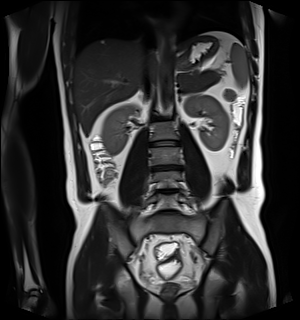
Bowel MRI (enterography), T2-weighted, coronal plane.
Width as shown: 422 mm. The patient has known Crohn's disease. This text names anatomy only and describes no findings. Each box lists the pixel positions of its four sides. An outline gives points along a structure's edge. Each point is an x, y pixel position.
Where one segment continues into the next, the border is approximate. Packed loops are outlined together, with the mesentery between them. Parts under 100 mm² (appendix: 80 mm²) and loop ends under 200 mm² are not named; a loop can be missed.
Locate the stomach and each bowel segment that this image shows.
The stomach lies at outline (203, 35) (211, 35) (218, 40) (219, 47) (217, 52) (196, 67) (186, 70) (177, 69) (177, 58) (183, 54) (199, 37).
The cecum occupies box left=96, top=170, right=117, bottom=188.
The ascending colon lies at outline (94, 135) (98, 135) (101, 138) (105, 150) (111, 157) (110, 161) (114, 162) (116, 165) (115, 169) (104, 169) (98, 171) (94, 168) (92, 154) (88, 147) (90, 140).
The transverse colon occupies outline (213, 57) (215, 58) (215, 60) (206, 69) (202, 69) (201, 67) (203, 64).
Descending colon: outline (240, 95) (245, 96) (244, 104) (242, 106) (243, 124) (239, 133) (235, 154) (233, 158) (230, 158) (228, 148) (232, 143) (232, 131) (234, 125) (230, 105) (235, 103) (237, 101) (237, 96).
The sigmoid colon lies at outline (172, 241) (179, 243) (179, 249) (165, 261) (158, 262) (153, 255) (153, 248) (161, 242).
Rectum: outline (179, 250) (183, 264) (181, 270) (173, 278) (163, 280) (155, 271) (155, 266) (158, 263) (165, 262).